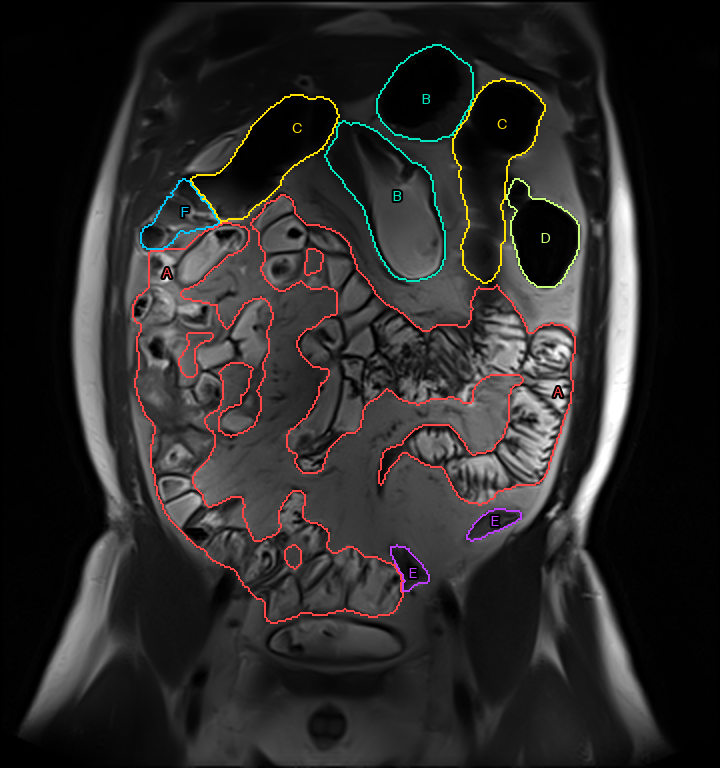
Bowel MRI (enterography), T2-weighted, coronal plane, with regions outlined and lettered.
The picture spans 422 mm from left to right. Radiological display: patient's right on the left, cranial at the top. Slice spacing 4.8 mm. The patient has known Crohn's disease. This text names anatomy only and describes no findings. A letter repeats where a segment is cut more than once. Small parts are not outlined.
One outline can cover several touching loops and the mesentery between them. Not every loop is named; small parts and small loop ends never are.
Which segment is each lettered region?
A: small intestine
B: stomach
C: transverse colon
D: descending colon
E: sigmoid colon
F: ascending colon